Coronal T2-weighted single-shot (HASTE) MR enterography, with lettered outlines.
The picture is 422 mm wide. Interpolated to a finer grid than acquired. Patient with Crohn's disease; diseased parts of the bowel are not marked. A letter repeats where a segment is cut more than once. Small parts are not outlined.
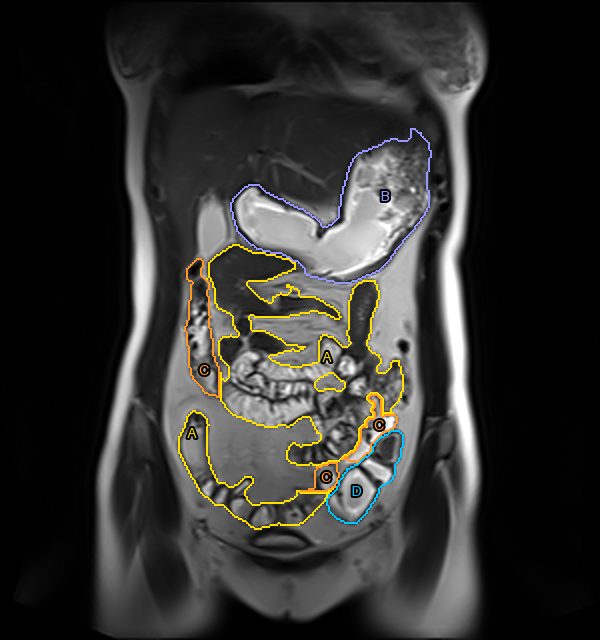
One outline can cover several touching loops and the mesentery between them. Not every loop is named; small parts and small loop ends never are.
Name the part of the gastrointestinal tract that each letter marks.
A: jejunum/ileum
B: stomach
C: transverse colon
D: sigmoid colon